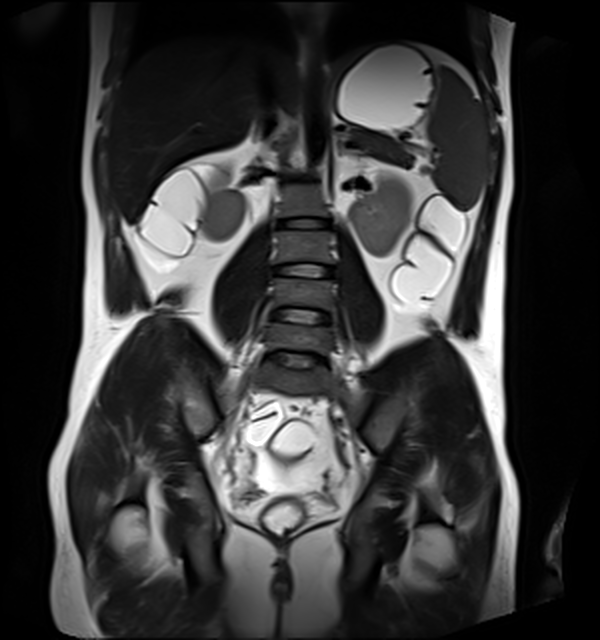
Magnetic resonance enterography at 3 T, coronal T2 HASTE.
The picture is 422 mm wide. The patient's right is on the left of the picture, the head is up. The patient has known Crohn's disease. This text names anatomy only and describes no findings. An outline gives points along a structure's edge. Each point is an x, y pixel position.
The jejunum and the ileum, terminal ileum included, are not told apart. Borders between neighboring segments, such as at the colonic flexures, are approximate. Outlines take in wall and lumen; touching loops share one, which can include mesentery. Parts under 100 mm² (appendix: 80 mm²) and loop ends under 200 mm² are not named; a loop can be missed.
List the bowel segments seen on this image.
The slice passes through the stomach on the patient's left, the small intestine (jejunum and ileum), the ascending colon on the patient's right, the descending colon on the patient's left, the sigmoid colon and the rectum.
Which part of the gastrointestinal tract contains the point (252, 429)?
Small intestine (jejunum and ileum).
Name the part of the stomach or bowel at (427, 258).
Descending colon.
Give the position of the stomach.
Outline (386, 42) (409, 44) (433, 62) (435, 97) (417, 125) (397, 133) (370, 133) (336, 117) (332, 109) (332, 94) (348, 64).
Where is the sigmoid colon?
Outline (288, 416) (305, 420) (315, 430) (315, 447) (297, 465) (284, 467) (270, 459) (264, 448) (268, 445) (268, 436).
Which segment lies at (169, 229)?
Ascending colon.